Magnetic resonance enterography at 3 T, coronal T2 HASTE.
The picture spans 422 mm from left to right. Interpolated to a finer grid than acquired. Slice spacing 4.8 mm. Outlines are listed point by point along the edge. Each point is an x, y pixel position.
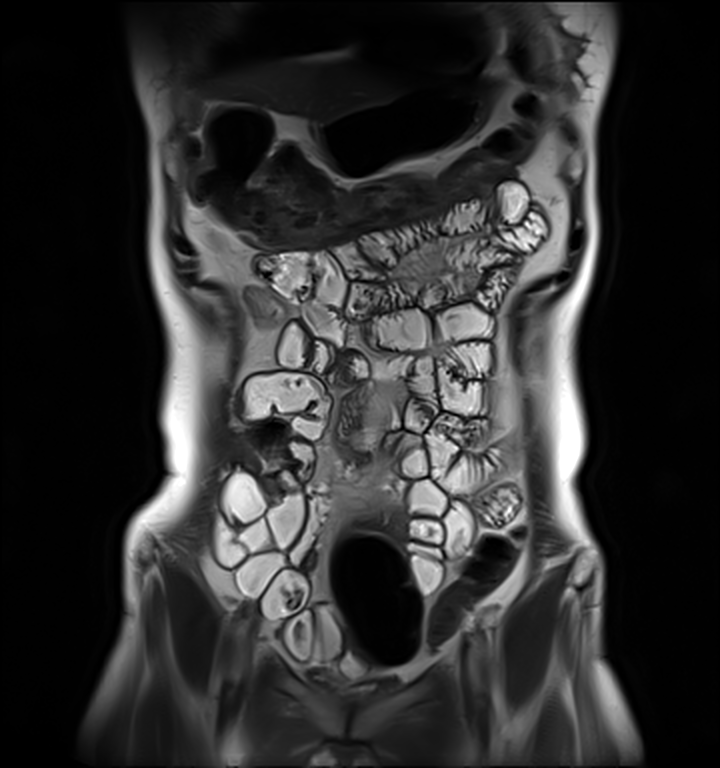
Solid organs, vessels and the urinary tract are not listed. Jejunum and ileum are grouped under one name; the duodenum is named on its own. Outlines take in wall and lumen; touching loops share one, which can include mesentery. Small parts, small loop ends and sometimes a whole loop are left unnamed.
Seen on this image: the stomach, the small bowel on both sides of the midline, the transverse colon on both sides of the midline and the sigmoid colon.
Bowel segments:
- Stomach: outline (448, 86) (489, 86) (495, 92) (489, 121) (465, 143) (357, 179) (338, 175) (322, 161) (318, 132) (326, 122) (404, 94)
- Small bowel: outline (512, 178) (527, 184) (551, 224) (549, 239) (523, 260) (519, 275) (497, 312) (493, 340) (497, 363) (489, 380) (489, 415) (493, 422) (489, 443) (503, 440) (511, 450) (509, 467) (493, 483) (517, 484) (521, 507) (507, 525) (480, 529) (469, 553) (445, 564) (441, 587) (431, 595) (422, 595) (414, 583) (402, 542) (388, 531) (390, 516) (402, 504) (393, 493) (384, 491) (384, 484) (394, 475) (394, 462) (378, 451) (382, 434) (392, 425) (390, 404) (395, 402) (399, 408) (404, 403) (408, 397) (406, 384) (401, 379) (375, 378) (361, 414) (361, 431) (353, 440) (358, 448) (371, 450) (373, 457) (359, 468) (355, 479) (346, 479) (342, 471) (344, 460) (334, 437) (340, 396) (334, 391) (325, 433) (315, 444) (315, 479) (329, 486) (333, 507) (317, 538) (317, 557) (309, 572) (309, 601) (333, 604) (345, 647) (357, 660) (359, 673) (348, 679) (333, 665) (314, 667) (298, 663) (280, 643) (276, 635) (278, 624) (262, 617) (258, 604) (236, 589) (232, 574) (216, 565) (210, 551) (212, 522) (228, 471) (224, 442) (228, 434) (241, 436) (246, 429) (246, 424) (234, 415) (236, 392) (248, 374) (278, 369) (274, 348) (280, 328) (300, 315) (297, 307) (286, 305) (283, 321) (256, 323) (244, 299) (248, 286) (262, 285) (252, 271) (252, 258) (260, 252) (297, 254) (353, 246) (378, 232) (435, 220), minus the area inside outline (426, 246) (435, 246) (441, 252) (447, 269) (435, 281) (410, 289) (392, 272) (402, 258), outline (478, 270) (481, 270) (483, 279) (475, 293) (468, 295) (462, 289) (460, 274), outline (352, 328) (357, 328) (359, 337) (366, 348) (385, 356) (379, 371) (374, 369) (372, 362) (361, 349) (350, 345) (350, 330) and outline (432, 346) (443, 346) (443, 349) (437, 353) (434, 353) (433, 351) (430, 351)
- Transverse colon: outline (528, 94) (539, 100) (543, 115) (535, 126) (531, 151) (515, 166) (515, 177) (435, 219) (378, 231) (353, 245) (270, 253) (240, 241) (210, 215) (205, 203) (192, 201) (186, 191) (190, 160) (184, 146) (197, 140) (204, 151) (202, 132) (210, 114) (218, 108) (253, 108) (269, 114) (278, 142) (297, 142) (314, 166) (321, 168) (338, 188) (349, 192) (360, 184) (392, 176) (433, 178) (438, 170) (447, 170) (477, 148) (492, 132) (519, 122) (522, 118) (514, 111) (514, 102)
- Sigmoid colon: outline (344, 530) (377, 534) (389, 540) (407, 560) (413, 583) (423, 596) (423, 619) (419, 651) (405, 665) (389, 669) (368, 667) (352, 649) (352, 634) (332, 597) (328, 579) (330, 550); outline (516, 526) (525, 526) (527, 535) (517, 544) (519, 557) (513, 571) (463, 616) (443, 645) (430, 649) (428, 626) (432, 608) (444, 588) (456, 579) (460, 564) (484, 534) (507, 534)